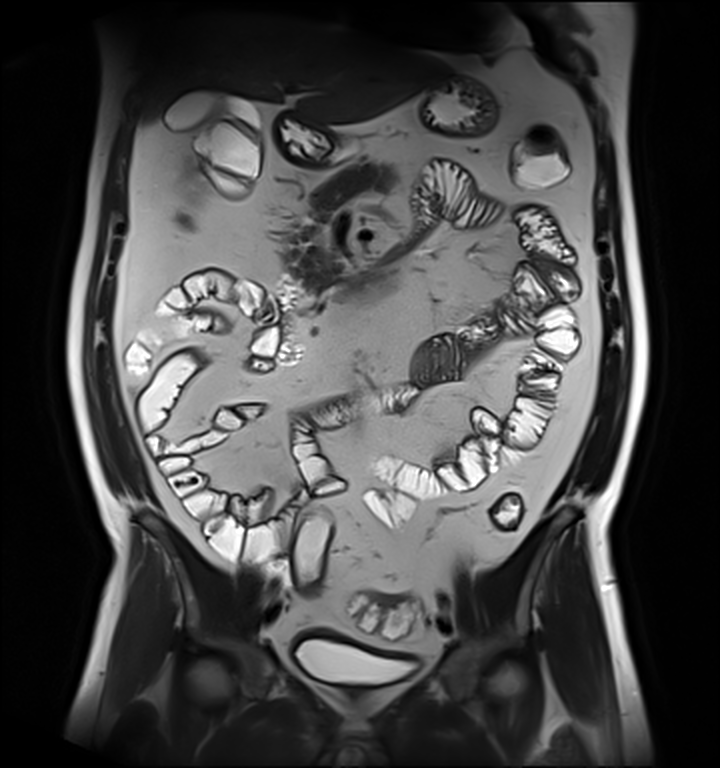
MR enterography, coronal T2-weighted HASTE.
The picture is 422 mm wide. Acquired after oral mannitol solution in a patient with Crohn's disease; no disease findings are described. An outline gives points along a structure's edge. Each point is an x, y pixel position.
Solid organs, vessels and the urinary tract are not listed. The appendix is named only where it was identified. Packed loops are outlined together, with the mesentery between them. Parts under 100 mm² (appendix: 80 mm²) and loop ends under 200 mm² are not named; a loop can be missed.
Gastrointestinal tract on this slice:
- Stomach: outline (280, 110) (301, 112) (334, 132) (355, 134) (361, 140) (361, 149) (347, 163) (331, 169) (292, 165) (276, 149) (270, 133) (270, 122); outline (444, 76) (473, 76) (493, 90) (501, 109) (497, 123) (487, 135) (446, 139) (422, 125) (418, 104)
- Duodenum: outline (388, 272) (395, 272) (395, 281) (373, 301) (356, 303) (353, 299) (340, 299) (340, 292) (346, 284) (370, 274); outline (432, 156) (439, 156) (445, 162) (445, 195) (441, 200) (437, 225) (418, 241) (408, 205) (408, 188) (414, 181) (418, 166)
- Jejunum/ileum: outline (200, 270) (223, 270) (243, 276) (271, 292) (285, 308) (287, 333) (297, 336) (305, 346) (303, 365) (287, 377) (252, 375) (244, 365) (244, 356) (256, 345) (252, 339) (254, 320) (235, 307) (226, 307) (233, 325) (225, 335) (198, 333) (187, 341) (170, 337) (143, 373) (128, 373) (120, 363) (120, 352) (128, 336) (172, 286); outline (186, 344) (203, 346) (213, 361) (179, 394) (171, 419) (159, 435) (177, 444) (194, 432) (203, 432) (210, 423) (208, 416) (224, 404) (267, 402) (269, 405) (259, 419) (250, 421) (225, 443) (198, 453) (193, 467) (209, 474) (210, 490) (235, 492) (247, 498) (266, 486) (275, 488) (277, 505) (267, 514) (268, 518) (304, 487) (286, 449) (288, 416) (304, 404) (344, 392) (351, 394) (347, 400) (349, 423) (337, 429) (318, 427) (315, 432) (331, 467) (338, 476) (345, 476) (351, 487) (343, 495) (312, 499) (297, 514) (285, 548) (293, 576) (291, 587) (281, 575) (266, 573) (263, 561) (234, 563) (212, 551) (200, 533) (200, 522) (180, 507) (144, 451) (134, 417) (134, 400) (154, 370) (176, 348); outline (526, 202) (553, 212) (563, 226) (567, 243) (579, 254) (579, 261) (571, 267) (583, 278) (581, 299) (569, 308) (575, 318) (573, 325) (581, 332) (581, 347) (559, 382) (555, 413) (541, 443) (529, 453) (520, 453) (507, 469) (494, 469) (487, 481) (473, 489) (464, 487) (435, 499) (418, 499) (399, 529) (384, 531) (374, 523) (362, 501) (364, 490) (378, 481) (372, 473) (374, 462) (384, 454) (393, 454) (406, 464) (457, 454) (472, 433) (470, 426) (474, 422) (470, 414) (474, 406) (483, 408) (485, 404) (503, 416) (516, 397) (514, 372) (532, 353) (532, 336) (511, 331) (501, 343) (488, 347) (467, 371) (447, 383) (428, 387) (403, 417) (382, 409) (376, 386) (415, 380) (410, 369) (412, 354) (424, 342) (508, 297) (522, 247) (522, 232) (514, 214); outline (448, 158) (469, 170) (479, 187) (507, 208) (507, 215) (497, 225) (481, 231) (454, 231) (440, 219) (446, 195) (444, 164)
- Ascending colon: outline (188, 156) (195, 158) (194, 170) (198, 169) (200, 158) (207, 158) (234, 174) (251, 178) (253, 193) (245, 201) (226, 201) (216, 191) (207, 203) (194, 207) (191, 199) (182, 199) (184, 192) (180, 189) (180, 178) (186, 175) (184, 162)
- Transverse colon: outline (228, 98) (247, 100) (261, 112) (263, 171) (259, 177) (252, 179) (234, 173) (202, 157) (192, 145) (192, 138); outline (514, 140) (521, 140) (528, 150) (551, 150) (558, 144) (565, 144) (569, 148) (569, 163) (573, 166) (569, 177) (549, 189) (516, 187) (508, 175) (510, 148)
- Descending colon: outline (536, 124) (553, 124) (561, 134) (561, 143) (551, 149) (528, 149) (522, 132)
- Sigmoid colon: outline (314, 504) (327, 506) (337, 527) (327, 546) (321, 593) (315, 599) (306, 599) (294, 589) (288, 546) (300, 516); outline (362, 588) (407, 592) (421, 598) (425, 614) (423, 637) (419, 641) (388, 641) (377, 633) (362, 633) (340, 607) (344, 598); outline (506, 490) (517, 492) (525, 502) (525, 515) (519, 527) (509, 533) (496, 529) (484, 517) (494, 496)